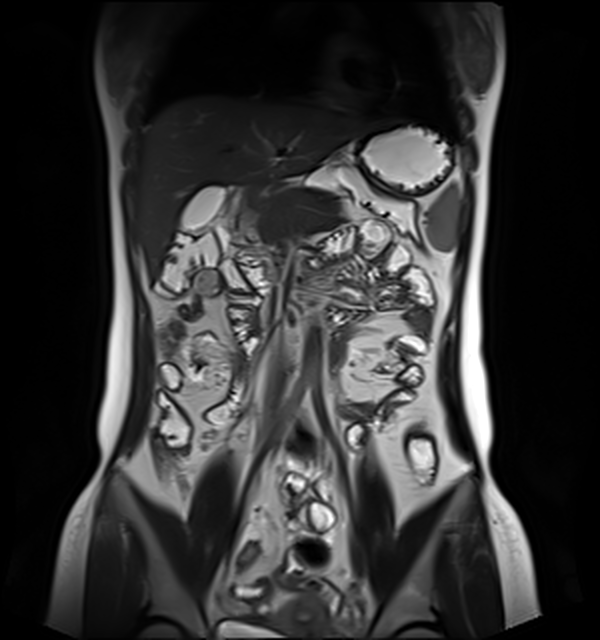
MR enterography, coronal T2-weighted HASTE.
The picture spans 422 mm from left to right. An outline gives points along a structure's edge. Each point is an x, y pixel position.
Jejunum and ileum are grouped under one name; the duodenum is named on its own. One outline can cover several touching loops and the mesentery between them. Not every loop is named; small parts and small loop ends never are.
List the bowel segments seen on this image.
This slice shows the stomach on both sides of the midline, the duodenum, the jejunum/ileum on both sides of the midline, the appendix on the patient's right, the ascending colon on the patient's right, the transverse colon on both sides of the midline, the descending colon on the patient's left and the sigmoid colon.
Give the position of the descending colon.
Outline (408, 220) (417, 222) (417, 227) (421, 234) (421, 241) (427, 250) (425, 255) (416, 247) (416, 244) (407, 235) (400, 235) (398, 233) (400, 224) (403, 224); outline (412, 422) (423, 422) (437, 436) (437, 471) (418, 471) (414, 475) (406, 467) (400, 430).
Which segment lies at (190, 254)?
Transverse colon.
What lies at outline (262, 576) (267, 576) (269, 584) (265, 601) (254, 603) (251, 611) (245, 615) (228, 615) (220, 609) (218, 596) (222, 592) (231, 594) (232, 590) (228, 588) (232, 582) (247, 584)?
Jejunum/ileum.